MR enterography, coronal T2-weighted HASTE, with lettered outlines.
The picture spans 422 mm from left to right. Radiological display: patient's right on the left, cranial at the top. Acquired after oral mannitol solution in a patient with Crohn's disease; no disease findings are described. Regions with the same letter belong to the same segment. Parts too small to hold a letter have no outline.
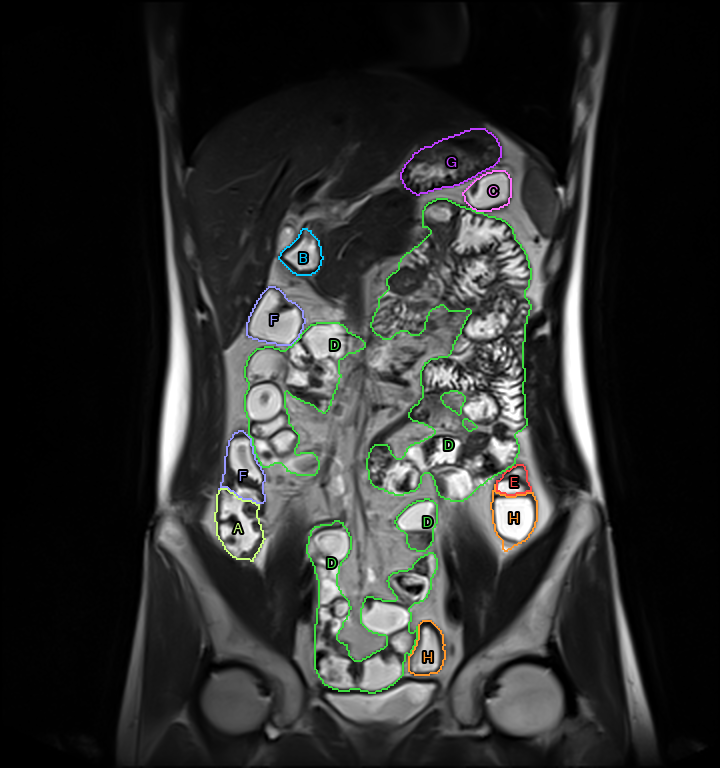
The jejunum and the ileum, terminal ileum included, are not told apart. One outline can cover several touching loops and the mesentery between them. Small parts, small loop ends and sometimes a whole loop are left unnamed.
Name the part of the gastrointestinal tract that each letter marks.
A: cecum
B: duodenum
C: transverse colon
D: small bowel
E: descending colon
F: ascending colon
G: stomach
H: sigmoid colon